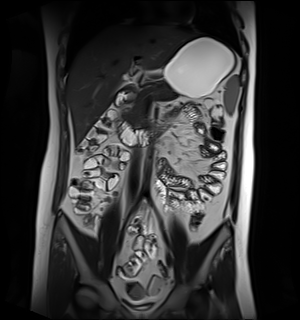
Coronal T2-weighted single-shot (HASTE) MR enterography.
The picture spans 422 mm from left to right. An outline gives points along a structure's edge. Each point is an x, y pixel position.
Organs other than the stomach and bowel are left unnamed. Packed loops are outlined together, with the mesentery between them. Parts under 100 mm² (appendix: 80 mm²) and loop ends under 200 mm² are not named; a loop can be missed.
This slice shows the stomach on both sides of the midline, the duodenum on both sides of the midline, the small intestine (jejunum and ileum) on both sides of the midline, the cecum on the patient's right, the ascending colon on the patient's right, the transverse colon on the patient's right, the descending colon on the patient's left and the sigmoid colon.
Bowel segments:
- Stomach: outline (125, 86) (131, 87) (122, 95) (122, 100) (126, 103) (116, 107) (114, 105) (114, 96) (118, 90); outline (199, 36) (210, 36) (227, 45) (236, 57) (236, 65) (211, 93) (199, 98) (191, 98) (180, 95) (174, 91) (164, 79) (162, 71) (165, 64) (179, 47) (187, 41)
- Duodenum: outline (175, 107) (179, 110) (177, 115) (170, 119) (166, 130) (153, 140) (151, 140) (146, 146) (127, 147) (119, 140) (114, 125) (114, 120) (117, 117) (126, 120) (133, 128) (149, 129) (159, 121) (162, 114); outline (131, 86) (136, 89) (138, 95) (132, 102) (125, 102) (123, 100) (123, 95) (132, 87)
- Small intestine (jejunum and ileum): outline (114, 143) (120, 144) (126, 150) (129, 151) (130, 158) (126, 163) (125, 167) (120, 170) (116, 167) (118, 159) (113, 156) (110, 158) (110, 164) (105, 166) (104, 169) (110, 173) (117, 173) (119, 175) (119, 180) (110, 191) (104, 191) (97, 188) (95, 184) (88, 180) (83, 181) (84, 179) (81, 173) (83, 169) (83, 161) (88, 155) (101, 153) (105, 146); outline (95, 214) (99, 215) (99, 218) (94, 222) (92, 228) (84, 224) (82, 220) (83, 216); outline (136, 215) (140, 215) (142, 221) (156, 235) (157, 252) (154, 258) (149, 258) (143, 263) (137, 275) (123, 279) (116, 275) (115, 271) (118, 265) (123, 265) (134, 253) (132, 244) (136, 235) (130, 234) (127, 231) (127, 227); outline (187, 102) (193, 102) (196, 104) (201, 113) (200, 120) (206, 127) (206, 135) (211, 140) (220, 143) (221, 147) (227, 155) (226, 175) (221, 181) (222, 189) (220, 193) (215, 195) (210, 201) (206, 201) (203, 209) (193, 213) (179, 208) (171, 211) (165, 211) (155, 184) (158, 170) (157, 162) (162, 157) (167, 160) (176, 175) (189, 178) (195, 188) (198, 188) (203, 184) (198, 179) (198, 176) (207, 174) (210, 170) (210, 165) (213, 162) (213, 160) (210, 157) (203, 157) (199, 150) (199, 146) (204, 141) (204, 137) (196, 132) (190, 121) (180, 111) (180, 107)
- Cecum: outline (70, 197) (78, 198) (81, 200) (89, 200) (92, 207) (84, 212) (75, 212)
- Ascending colon: outline (73, 176) (76, 176) (78, 178) (79, 183) (82, 181) (88, 181) (96, 186) (93, 189) (94, 193) (91, 196) (90, 200) (81, 199) (78, 197) (68, 195) (68, 188); outline (105, 112) (107, 115) (107, 119) (111, 124) (111, 129) (107, 131) (106, 139) (101, 142) (98, 148) (90, 154) (84, 152) (78, 154) (76, 153) (74, 150) (75, 145) (86, 135) (88, 131) (97, 122) (100, 116)
- Transverse colon: outline (111, 108) (114, 108) (118, 112) (118, 115) (113, 120) (112, 123) (108, 119) (108, 115) (106, 112)
- Descending colon: outline (198, 212) (204, 213) (204, 216) (197, 227) (190, 228) (189, 222) (191, 215); outline (207, 97) (212, 98) (222, 106) (224, 120) (222, 128) (225, 131) (222, 141) (214, 139) (210, 133) (211, 118) (203, 102) (203, 100)
- Sigmoid colon: outline (154, 274) (162, 279) (160, 290) (157, 294) (152, 296) (145, 296) (139, 300) (133, 300) (127, 295) (125, 291) (126, 282) (137, 281) (145, 289) (151, 276); outline (158, 260) (161, 260) (163, 265) (166, 269) (166, 272) (164, 274) (160, 271) (160, 269) (157, 264)